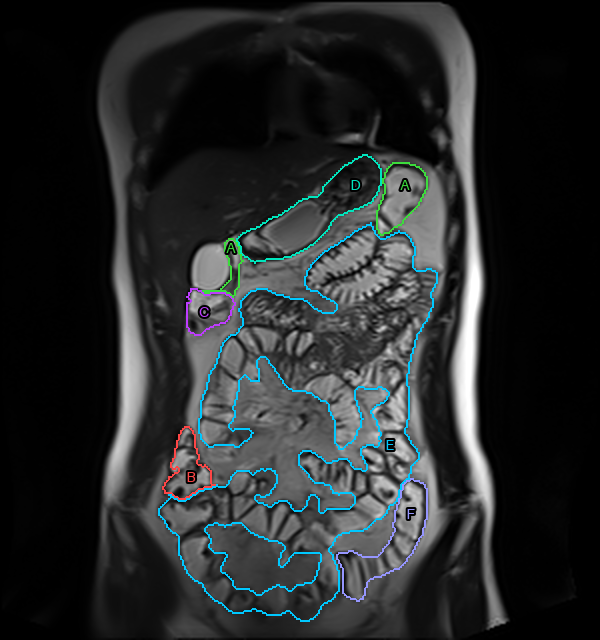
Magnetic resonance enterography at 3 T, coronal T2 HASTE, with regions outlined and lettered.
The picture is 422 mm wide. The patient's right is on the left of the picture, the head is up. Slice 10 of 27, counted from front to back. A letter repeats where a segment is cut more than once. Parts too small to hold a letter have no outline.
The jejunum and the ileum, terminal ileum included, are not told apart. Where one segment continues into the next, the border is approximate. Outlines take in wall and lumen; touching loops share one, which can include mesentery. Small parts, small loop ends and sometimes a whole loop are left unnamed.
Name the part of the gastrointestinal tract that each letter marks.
A: transverse colon
B: cecum
C: ascending colon
D: stomach
E: small intestine
F: sigmoid colon